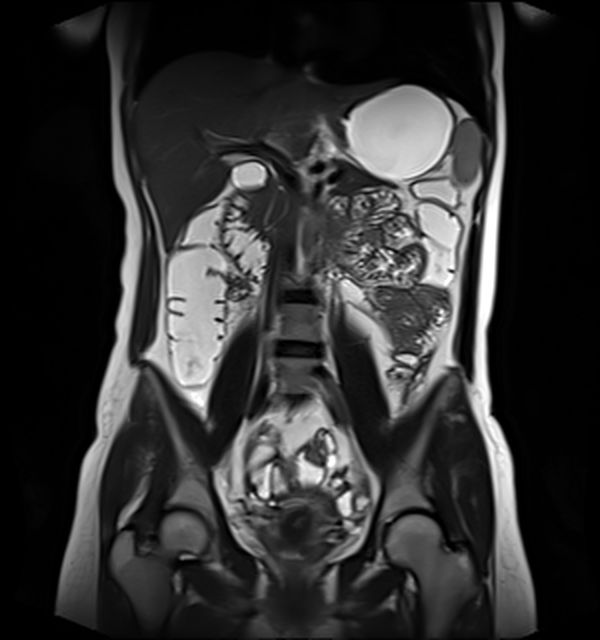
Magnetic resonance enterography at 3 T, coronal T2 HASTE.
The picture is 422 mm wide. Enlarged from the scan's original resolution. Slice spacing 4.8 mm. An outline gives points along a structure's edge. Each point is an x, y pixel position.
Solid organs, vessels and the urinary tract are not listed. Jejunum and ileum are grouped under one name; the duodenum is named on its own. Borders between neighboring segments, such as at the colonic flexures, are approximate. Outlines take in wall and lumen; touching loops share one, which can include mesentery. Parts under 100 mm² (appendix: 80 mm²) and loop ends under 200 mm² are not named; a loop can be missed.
Seen on this image: the stomach to the left of the midline, the duodenum on both sides of the midline, the small intestine (jejunum and ileum) on both sides of the midline, the ascending colon to the right of the midline, the transverse colon to the left of the midline, the descending colon to the left of the midline and the sigmoid colon.
The stomach is seen at outline (400, 82) (423, 84) (441, 94) (455, 112) (455, 131) (439, 167) (405, 183) (386, 183) (372, 177) (344, 155) (336, 120) (354, 102).
The duodenum lies in 2 separate regions: outline (250, 158) (261, 160) (271, 172) (269, 183) (251, 194) (247, 210) (249, 219) (271, 242) (269, 265) (263, 285) (256, 285) (246, 279) (234, 267) (218, 241) (224, 200) (234, 191) (228, 179) (228, 170) (232, 164); outline (338, 194) (347, 194) (351, 198) (349, 223) (339, 232) (335, 259) (330, 259) (324, 245) (324, 230) (330, 223) (328, 200).
The small intestine (jejunum and ileum) lies in 3 separate regions: outline (230, 272) (239, 274) (252, 284) (259, 286) (257, 295) (248, 295) (243, 298) (239, 304) (241, 308) (239, 311) (232, 311) (228, 307) (228, 274); outline (264, 424) (279, 430) (269, 443) (275, 448) (280, 462) (293, 460) (300, 453) (302, 444) (311, 440) (318, 428) (327, 428) (335, 438) (339, 446) (337, 453) (333, 454) (335, 461) (317, 481) (296, 485) (283, 497) (271, 501) (250, 497) (246, 491) (246, 446) (252, 434); outline (368, 188) (389, 188) (401, 198) (401, 211) (415, 224) (427, 252) (421, 283) (424, 286) (445, 286) (451, 298) (451, 317) (437, 337) (421, 351) (410, 349) (400, 353) (393, 365) (390, 357) (392, 346) (386, 332) (357, 307) (342, 301) (336, 284) (330, 283) (326, 277) (326, 272) (342, 261) (342, 234) (350, 225) (350, 196).
The ascending colon occupies outline (216, 202) (221, 202) (221, 215) (215, 245) (227, 264) (227, 329) (223, 349) (205, 386) (205, 399) (200, 405) (194, 403) (176, 381) (168, 357) (164, 329) (166, 256) (178, 245) (188, 220).
The transverse colon is seen at outline (432, 176) (447, 176) (457, 186) (459, 203) (455, 213) (463, 218) (465, 235) (457, 248) (457, 265) (451, 281) (424, 285) (422, 280) (426, 275) (428, 252) (422, 228) (412, 223) (416, 198) (410, 193) (410, 186).
The descending colon is seen at outline (426, 346) (435, 348) (437, 355) (427, 364) (425, 387) (419, 395) (404, 401) (402, 396) (406, 386) (392, 383) (386, 372) (398, 363) (400, 354) (410, 351) (408, 348) (421, 352).
The sigmoid colon lies at outline (334, 462) (338, 466) (349, 466) (347, 477) (353, 482) (349, 492) (349, 515) (345, 517) (340, 513) (338, 496) (320, 489) (318, 485) (324, 472).